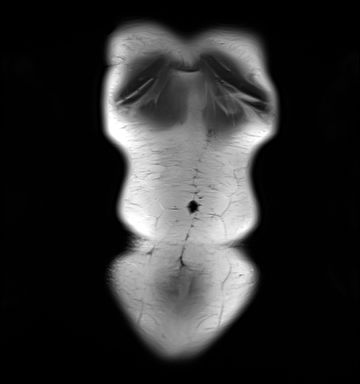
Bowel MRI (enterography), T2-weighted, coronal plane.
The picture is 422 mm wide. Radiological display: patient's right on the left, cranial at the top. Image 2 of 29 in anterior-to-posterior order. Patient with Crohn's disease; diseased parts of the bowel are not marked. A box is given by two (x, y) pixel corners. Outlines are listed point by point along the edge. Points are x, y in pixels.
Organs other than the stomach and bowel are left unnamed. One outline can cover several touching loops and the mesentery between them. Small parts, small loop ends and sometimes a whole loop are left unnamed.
None of the segments from stomach to rectum is seen here.